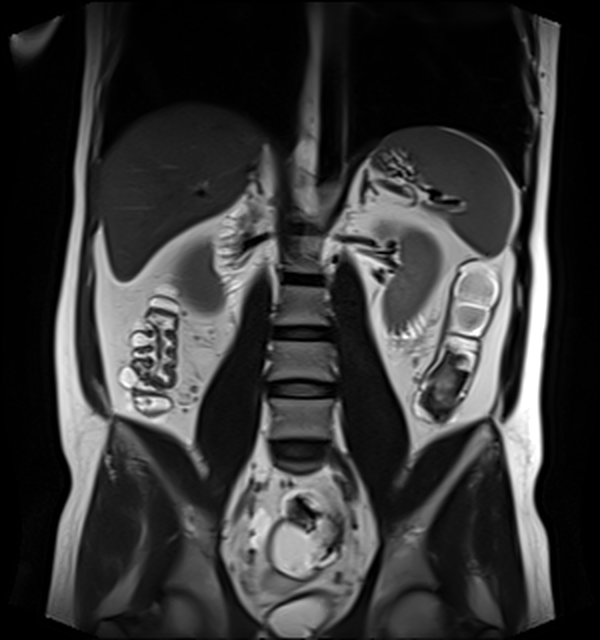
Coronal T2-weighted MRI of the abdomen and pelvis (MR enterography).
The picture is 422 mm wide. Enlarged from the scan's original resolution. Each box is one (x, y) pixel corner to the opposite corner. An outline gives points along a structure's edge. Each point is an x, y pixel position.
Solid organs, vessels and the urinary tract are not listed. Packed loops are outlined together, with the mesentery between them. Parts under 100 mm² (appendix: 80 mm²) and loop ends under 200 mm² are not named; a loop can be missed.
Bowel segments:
- Stomach: box (372, 148) to (415, 185)
- Duodenum: outline 228,212 235,212 239,218 239,231 229,245 236,256 253,266 251,275 241,286 239,305 233,313 228,313 228,300 214,265 216,250 212,247 218,222
- Cecum: box (126, 390) to (173, 417)
- Ascending colon: box (118, 284) to (179, 393)
- Descending colon: outline 474,256 491,260 499,270 501,297 481,338 479,365 467,397 449,421 426,423 414,417 410,407 416,382 434,357 456,266
- Sigmoid colon: outline 292,486 315,488 339,504 343,512 339,549 324,543 305,527 294,525 289,519 280,519 282,516 276,511 276,500
- Rectum: box (264, 598) to (329, 639); outline 278,520 289,520 294,526 305,528 324,544 339,550 341,559 316,571 309,579 290,579 280,575 272,567 268,555 268,534